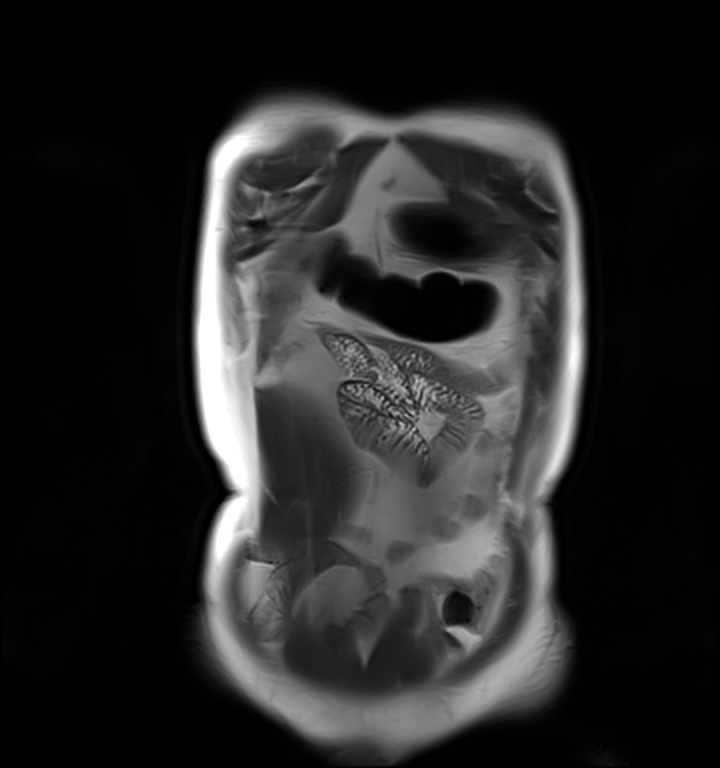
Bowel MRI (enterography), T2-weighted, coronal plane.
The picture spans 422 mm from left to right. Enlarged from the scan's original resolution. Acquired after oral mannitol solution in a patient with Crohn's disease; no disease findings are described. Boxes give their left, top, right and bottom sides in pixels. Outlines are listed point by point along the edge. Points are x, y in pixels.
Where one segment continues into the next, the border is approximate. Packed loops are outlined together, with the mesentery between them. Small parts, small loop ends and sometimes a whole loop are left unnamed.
Seen on this image: the stomach, the small bowel on both sides, the transverse colon on both sides and the sigmoid colon on the left side.
{"stomach": "box left=390, top=202, right=505, bottom=263", "small bowel": "outline (326, 542) (335, 542) (356, 558) (383, 570) (389, 605) (381, 612) (377, 633) (373, 637) (358, 637) (348, 627) (348, 622) (356, 617) (352, 612) (363, 610) (362, 602) (374, 596) (368, 580) (355, 565) (334, 565) (301, 588) (297, 601) (291, 606) (291, 629) (277, 641) (260, 641) (250, 625) (250, 610) (260, 599) (268, 574) (284, 562) (287, 564); outline (320, 322) (358, 340) (362, 338) (356, 332) (363, 330) (413, 344) (490, 376) (488, 366) (501, 364) (509, 374) (507, 387) (493, 395) (475, 394) (483, 408) (481, 429) (495, 438) (489, 453) (485, 457) (474, 455) (470, 443) (433, 485) (420, 487) (367, 449) (358, 447) (336, 399) (338, 384) (348, 374) (314, 333) (322, 329), minus the area inside outline (370, 346) (372, 348) (379, 348) (383, 353) (379, 357) (377, 355) (374, 355) (372, 353) (372, 350) (370, 349) and outline (422, 412) (437, 412) (443, 416) (443, 425) (429, 439) (418, 427); box left=324, top=524, right=373, bottom=545; box left=386, top=540, right=411, bottom=563; box left=432, top=516, right=461, bottom=541; box left=460, top=494, right=487, bottom=519", "transverse colon": "outline (328, 234) (341, 234) (352, 254) (367, 256) (380, 272) (419, 278) (432, 270) (449, 270) (460, 278) (481, 278) (495, 284) (499, 309) (491, 327) (455, 343) (420, 343) (344, 311) (335, 301) (322, 297) (312, 285) (312, 278) (296, 269) (298, 258)", "sigmoid colon": "box left=430, top=572, right=493, bottom=629"}